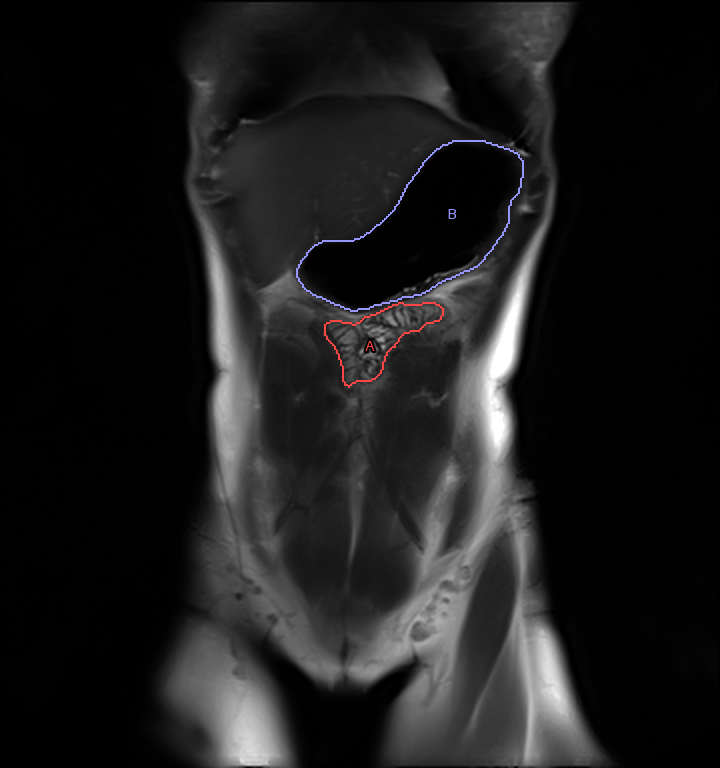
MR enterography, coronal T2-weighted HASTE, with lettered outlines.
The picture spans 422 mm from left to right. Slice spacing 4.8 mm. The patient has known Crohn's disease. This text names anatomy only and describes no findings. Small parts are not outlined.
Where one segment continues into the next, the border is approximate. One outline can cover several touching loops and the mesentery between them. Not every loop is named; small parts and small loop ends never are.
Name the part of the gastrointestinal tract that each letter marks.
A: jejunum/ileum
B: stomach